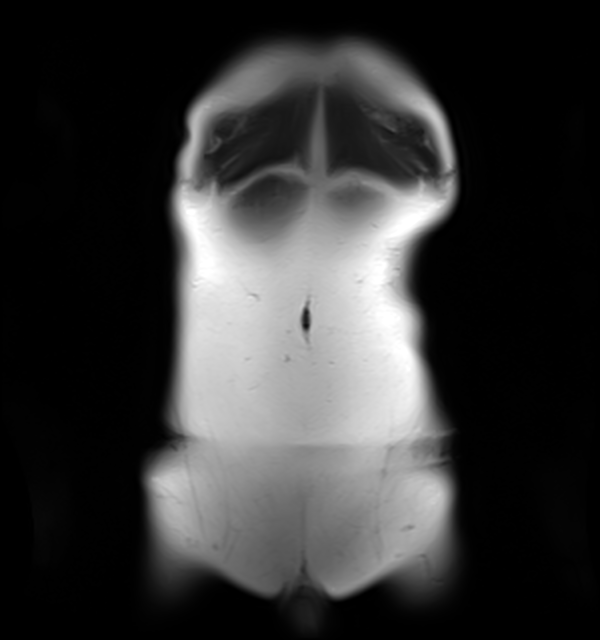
Magnetic resonance enterography at 3 T, coronal T2 HASTE.
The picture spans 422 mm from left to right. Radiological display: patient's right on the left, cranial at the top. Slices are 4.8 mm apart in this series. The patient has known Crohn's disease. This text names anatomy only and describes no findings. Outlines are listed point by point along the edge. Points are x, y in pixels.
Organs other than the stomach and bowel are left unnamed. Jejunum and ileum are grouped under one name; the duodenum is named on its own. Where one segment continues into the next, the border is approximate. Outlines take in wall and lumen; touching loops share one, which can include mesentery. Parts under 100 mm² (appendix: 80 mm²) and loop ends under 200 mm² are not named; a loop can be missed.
No stomach, small bowel, colon or rectum is identified on this slice.